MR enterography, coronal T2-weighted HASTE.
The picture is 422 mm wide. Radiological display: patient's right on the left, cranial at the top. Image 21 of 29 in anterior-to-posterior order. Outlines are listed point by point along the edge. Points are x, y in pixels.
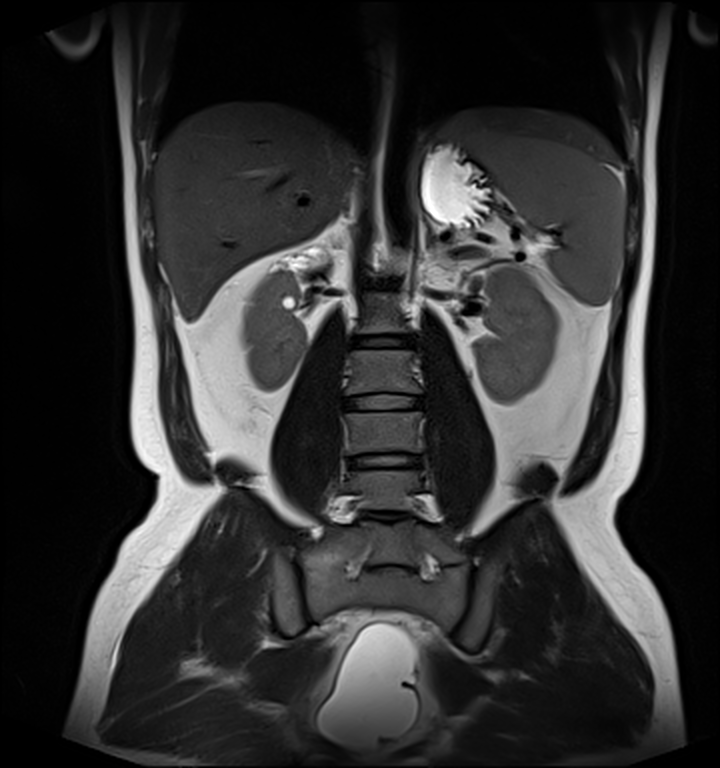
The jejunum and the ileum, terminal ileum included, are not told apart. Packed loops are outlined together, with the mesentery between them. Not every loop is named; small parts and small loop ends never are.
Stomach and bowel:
- Stomach: outline 440,140 461,144 487,172 495,203 491,219 481,227 448,229 434,223 420,207 418,168 424,152
- Duodenum: outline 310,242 321,242 327,248 327,255 319,265 303,273 287,269 266,271 282,256
- Sigmoid colon: outline 376,620 401,624 421,648 425,667 419,681 400,681 379,653 366,649 354,637 364,624
- Rectum: outline 354,638 366,650 375,652 400,682 415,686 421,700 417,723 401,739 373,755 358,755 326,741 314,725 316,710 328,695 340,660